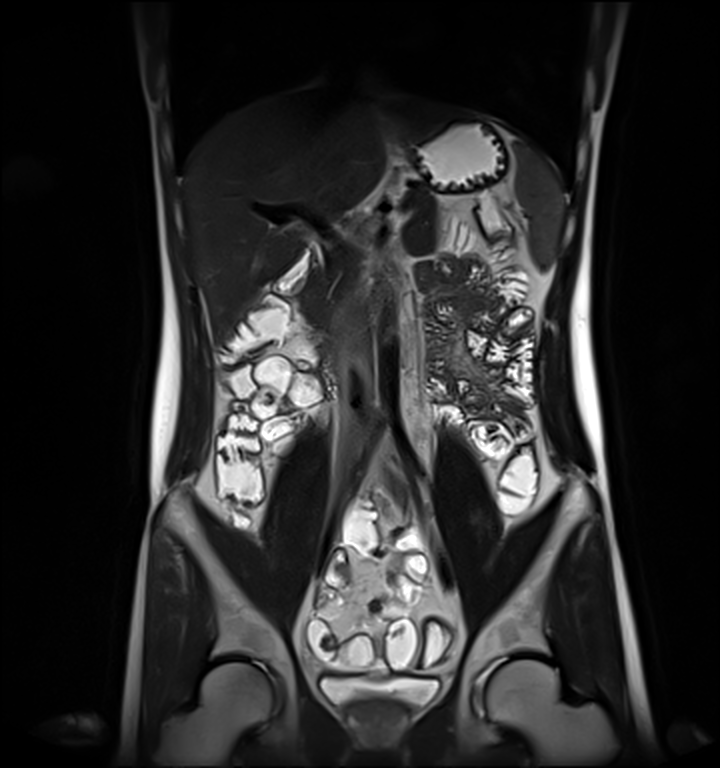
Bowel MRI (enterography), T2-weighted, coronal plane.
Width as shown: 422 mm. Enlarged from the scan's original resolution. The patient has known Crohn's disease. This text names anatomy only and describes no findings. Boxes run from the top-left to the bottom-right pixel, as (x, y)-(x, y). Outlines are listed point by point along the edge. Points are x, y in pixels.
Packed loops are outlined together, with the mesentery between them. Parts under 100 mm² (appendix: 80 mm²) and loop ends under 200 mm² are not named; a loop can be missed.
This slice shows the stomach on the left side, the duodenum, the jejunum/ileum on both sides, the ascending colon on the right side, the descending colon on the left side and the sigmoid colon on the left side.
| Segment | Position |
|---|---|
| stomach | box (408, 120)-(509, 195) |
| duodenum | outline (306, 244) (315, 250) (317, 261) (311, 266) (301, 289) (289, 299) (274, 295) (274, 278); outline (320, 360) (327, 360) (329, 367) (333, 368) (333, 373) (337, 374) (335, 393) (320, 381) (316, 367); outline (390, 262) (397, 262) (405, 270) (407, 279) (376, 309) (376, 280) (380, 270) |
| jejunum/ileum | outline (304, 352) (309, 352) (311, 365) (327, 393) (335, 397) (321, 404) (317, 415) (295, 432) (283, 453) (274, 455) (262, 441) (260, 420) (250, 411) (250, 402) (260, 387) (254, 366) (260, 358) (272, 354) (297, 360); outline (360, 494) (371, 494) (375, 498) (379, 510) (377, 525) (385, 553) (379, 557) (362, 555) (345, 546) (349, 585) (343, 590) (345, 603) (329, 625) (338, 640) (365, 632) (375, 640) (378, 648) (382, 645) (388, 622) (374, 617) (368, 611) (368, 602) (388, 591) (386, 576) (395, 572) (402, 563) (402, 556) (392, 547) (392, 530) (398, 526) (417, 528) (423, 542) (423, 553) (429, 560) (429, 571) (423, 580) (419, 599) (399, 610) (418, 630) (423, 620) (421, 655) (415, 669) (344, 673) (316, 659) (304, 639) (304, 626) (314, 615) (314, 592) (322, 581) (332, 552) (340, 543) (342, 516) (348, 504); outline (450, 220) (469, 226) (471, 249) (488, 264) (496, 261) (494, 254) (498, 250) (513, 250) (511, 261) (529, 274) (527, 303) (535, 312) (531, 431) (520, 437) (509, 455) (501, 459) (484, 457) (461, 429) (438, 421) (424, 391) (424, 296) (416, 285) (414, 268) (442, 251), excluding the area inside outline (460, 346) (461, 349) (469, 356) (469, 359) (473, 364) (473, 371) (471, 373) (468, 373) (467, 371) (464, 371) (463, 369) (460, 369) (454, 365) (454, 362) (458, 357) (458, 348) |
| ascending colon | outline (264, 294) (273, 294) (291, 306) (293, 333) (281, 345) (266, 347) (253, 366) (259, 387) (249, 402) (249, 411) (259, 422) (263, 442) (265, 499) (257, 507) (250, 507) (220, 501) (214, 493) (214, 438) (230, 401) (230, 394) (218, 381) (214, 340) (231, 332) |
| descending colon | box (474, 200)-(517, 249); outline (526, 440) (535, 444) (541, 472) (539, 489) (535, 495) (514, 495) (498, 483) (498, 476) (514, 446) |
| sigmoid colon | box (416, 616)-(455, 669); outline (498, 484) (514, 496) (537, 494) (535, 501) (521, 515) (506, 517) (496, 503) |